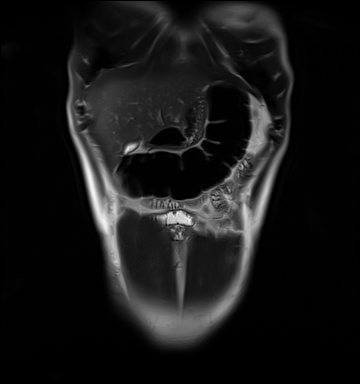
Bowel MRI (enterography), T2-weighted, coronal plane: 7 slices, ordered from front to back.
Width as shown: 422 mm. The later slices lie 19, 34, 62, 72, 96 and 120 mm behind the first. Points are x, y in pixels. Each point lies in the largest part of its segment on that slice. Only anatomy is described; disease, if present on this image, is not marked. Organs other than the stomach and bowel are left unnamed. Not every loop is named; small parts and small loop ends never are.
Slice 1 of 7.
Stomach (174, 137), small intestine (185, 219), transverse colon (160, 174).
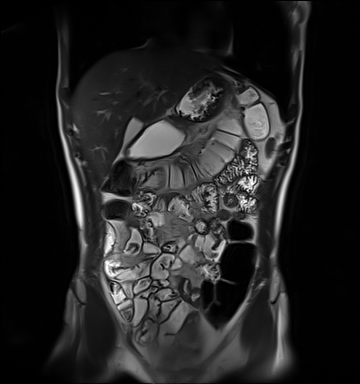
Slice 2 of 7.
Stomach (204, 100), small intestine (110, 241), transverse colon (221, 149), descending colon (237, 264), sigmoid colon (206, 288).
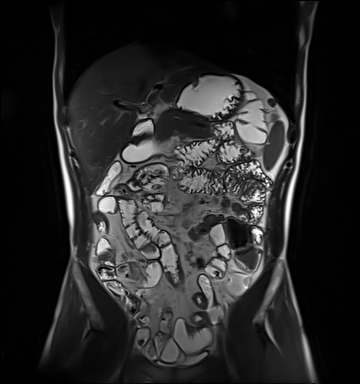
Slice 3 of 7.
Stomach (216, 97), duodenum (146, 126), small intestine (256, 231), transverse colon (112, 177), descending colon (247, 258), sigmoid colon (205, 284).
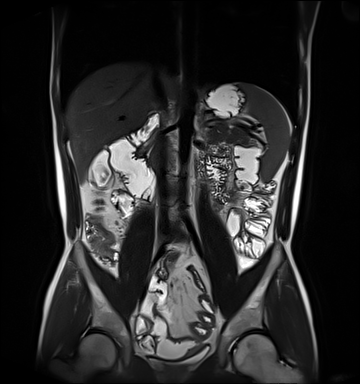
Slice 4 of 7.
Stomach (225, 101), duodenum (139, 179), small intestine (162, 298), cecum (105, 253), ascending colon (93, 221), transverse colon (106, 179), descending colon (247, 158), sigmoid colon (203, 330).
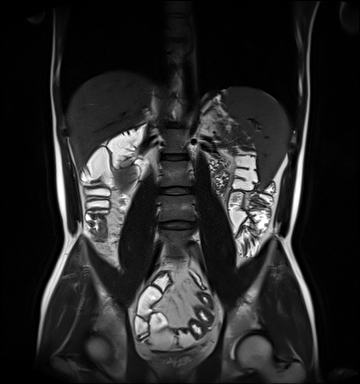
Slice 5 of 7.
Duodenum (123, 146), small intestine (151, 297), cecum (94, 228), ascending colon (96, 179), descending colon (246, 178), sigmoid colon (197, 329).
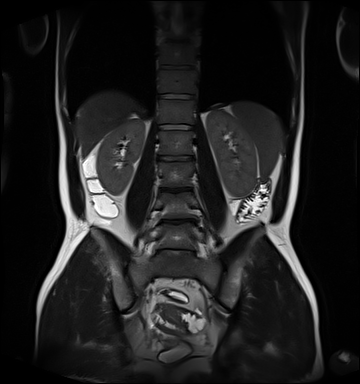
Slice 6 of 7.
Small intestine (167, 324), ascending colon (105, 206), descending colon (234, 205), sigmoid colon (195, 323), rectum (177, 350).
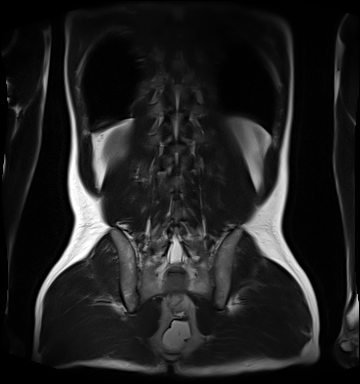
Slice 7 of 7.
Rectum (178, 332).
Summary: stomach on slices 1, 2, 3 and 4; duodenum on slices 3, 4 and 5; small intestine on slices 1, 2, 3, 4, 5 and 6; cecum on slices 4 and 5; ascending colon on slices 4, 5 and 6; transverse colon on slices 1, 2, 3 and 4; descending colon on slices 2, 3, 4, 5 and 6; sigmoid colon on slices 2, 3, 4, 5 and 6; rectum on slices 6 and 7.